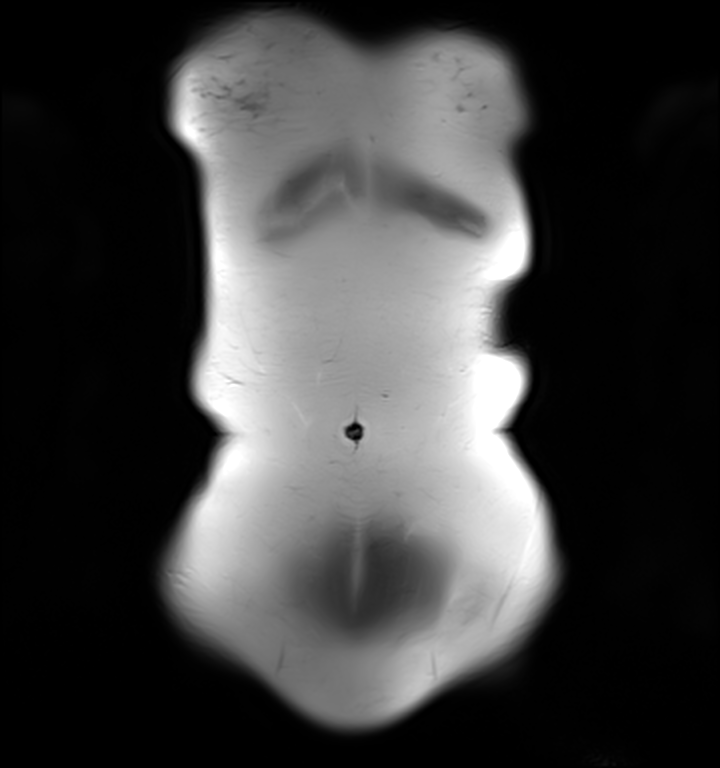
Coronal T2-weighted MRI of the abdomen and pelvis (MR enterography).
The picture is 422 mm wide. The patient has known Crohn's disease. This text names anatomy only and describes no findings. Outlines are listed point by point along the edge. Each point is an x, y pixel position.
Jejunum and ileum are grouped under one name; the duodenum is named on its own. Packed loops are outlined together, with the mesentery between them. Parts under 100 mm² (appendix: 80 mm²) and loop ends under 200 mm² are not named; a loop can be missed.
No stomach, small bowel, colon or rectum is identified on this slice.